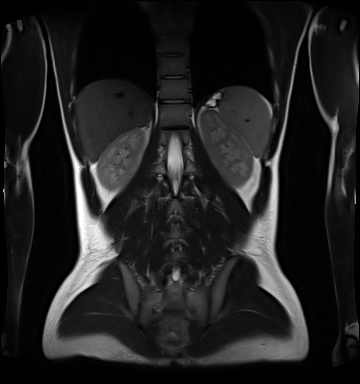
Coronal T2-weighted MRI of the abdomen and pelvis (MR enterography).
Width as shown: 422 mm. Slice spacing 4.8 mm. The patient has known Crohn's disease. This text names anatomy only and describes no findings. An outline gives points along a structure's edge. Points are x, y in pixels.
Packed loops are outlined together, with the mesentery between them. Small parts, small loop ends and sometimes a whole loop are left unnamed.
This slice shows the stomach on the left side.
The stomach occupies outline (219, 90) (223, 91) (223, 96) (218, 102) (217, 105) (214, 107) (206, 107) (204, 109) (202, 109) (202, 107) (209, 97) (214, 92).